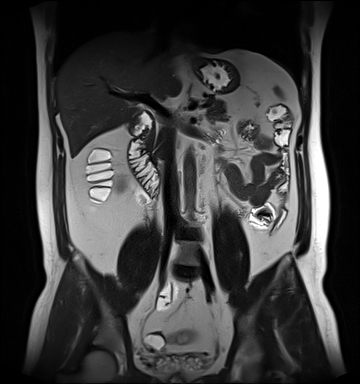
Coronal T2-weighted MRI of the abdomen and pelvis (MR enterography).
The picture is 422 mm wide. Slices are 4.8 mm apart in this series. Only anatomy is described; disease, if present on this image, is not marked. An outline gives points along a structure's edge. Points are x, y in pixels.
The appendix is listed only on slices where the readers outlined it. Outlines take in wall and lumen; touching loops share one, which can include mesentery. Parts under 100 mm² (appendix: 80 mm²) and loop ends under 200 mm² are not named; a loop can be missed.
Seen on this image: the stomach, the duodenum on the right side, the small intestine on both sides, the ascending colon on the right side, the descending colon on the left side, the sigmoid colon and the rectum.
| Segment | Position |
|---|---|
| stomach | outline (211, 58) (226, 60) (237, 69) (239, 85) (234, 90) (227, 93) (214, 92) (196, 76) (195, 68) (204, 60) |
| duodenum | outline (142, 110) (149, 111) (154, 119) (154, 125) (147, 132) (144, 139) (145, 146) (160, 174) (159, 193) (154, 197) (151, 197) (137, 181) (128, 166) (126, 157) (127, 145) (133, 137) (130, 133) (134, 127) (134, 118) |
| small intestine | outline (137, 189) (142, 189) (152, 199) (150, 206) (142, 204) (137, 200) (135, 196); outline (169, 282) (178, 287) (177, 296) (166, 309) (158, 310) (155, 306) (157, 294) (160, 289); outline (242, 120) (252, 120) (259, 125) (260, 131) (271, 140) (272, 147) (268, 151) (276, 154) (278, 157) (278, 162) (265, 167) (265, 177) (269, 176) (274, 168) (283, 175) (282, 180) (271, 191) (267, 199) (274, 206) (276, 215) (266, 229) (257, 229) (249, 224) (247, 214) (252, 206) (247, 200) (239, 199) (230, 190) (221, 167) (221, 162) (223, 161) (233, 163) (239, 168) (243, 182) (247, 184) (252, 181) (250, 161) (252, 156) (260, 151) (244, 141) (237, 133) (236, 125) |
| ascending colon | outline (95, 147) (106, 148) (112, 155) (110, 160) (113, 169) (111, 191) (106, 200) (99, 204) (93, 203) (90, 200) (88, 191) (92, 184) (87, 181) (85, 171) (87, 156) |
| descending colon | outline (278, 103) (286, 105) (293, 117) (292, 130) (287, 147) (289, 155) (290, 182) (285, 203) (287, 215) (277, 231) (270, 236) (269, 232) (277, 216) (280, 204) (280, 198) (276, 193) (276, 189) (283, 182) (284, 175) (278, 169) (279, 154) (278, 147) (273, 141) (273, 124) (268, 120) (265, 113) (269, 106) |
| sigmoid colon | outline (181, 330) (188, 330) (192, 332) (194, 334) (193, 339) (186, 344) (168, 342) (162, 351) (156, 352) (149, 351) (142, 343) (142, 339) (150, 332) (159, 331) (167, 338) (170, 335) |
| rectum | outline (178, 372) (183, 378) (184, 383) (169, 383) (168, 379) (170, 376) |